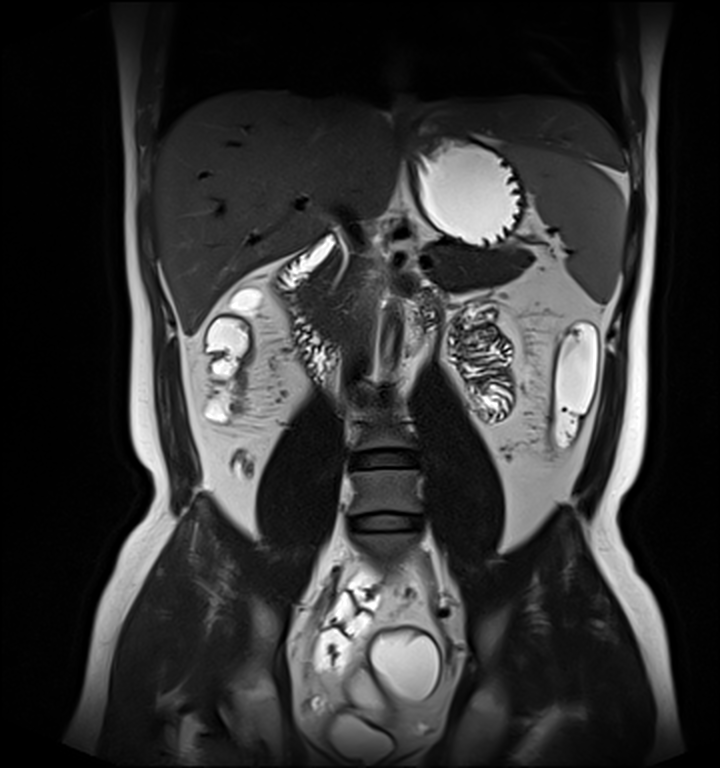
Bowel MRI (enterography), T2-weighted, coronal plane.
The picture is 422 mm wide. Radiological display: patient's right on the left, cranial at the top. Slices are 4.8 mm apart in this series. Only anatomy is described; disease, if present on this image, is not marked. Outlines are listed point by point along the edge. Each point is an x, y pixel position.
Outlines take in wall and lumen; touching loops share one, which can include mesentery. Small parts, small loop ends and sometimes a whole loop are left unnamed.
The slice passes through the stomach on the left side, the duodenum on both sides, the small intestine on both sides, the appendix on the right side, the ascending colon on the right side, the descending colon on the left side, the sigmoid colon and the rectum.
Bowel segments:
- Stomach: outline 444,134 469,136 493,146 509,160 521,180 527,204 523,217 515,231 497,247 476,249 442,235 422,219 414,203 408,183 408,160 416,148
- Duodenum: outline 326,232 335,232 339,243 325,265 309,278 299,294 301,305 313,325 343,350 333,379 327,385 320,385 298,365 286,314 270,282 276,268 286,258 309,248; outline 422,280 429,280 441,295 428,297 414,315 406,309 404,302 422,289
- Small intestine: outline 360,568 371,568 379,574 381,603 371,627 353,642 353,655 345,671 318,673 312,667 316,636 338,592; outline 442,294 445,296 441,300 445,319 435,329 420,327 416,314 428,298 439,298; outline 476,296 495,300 499,310 497,325 515,350 511,362 515,405 507,419 491,425 476,417 464,380 444,359 444,334 452,321 450,316
- Appendix: outline 234,450 245,450 253,462 253,475 249,479 228,471
- Ascending colon: outline 242,286 255,286 263,296 257,315 251,318 255,357 247,366 243,411 236,413 229,425 214,425 202,413 210,389 208,356 202,349 202,338 210,320 228,309 230,296
- Descending colon: outline 582,318 597,326 601,338 597,393 577,441 569,449 552,451 546,443 546,418 554,350 566,326
- Sigmoid colon: outline 402,624 427,630 443,654 437,687 425,703 415,707 404,707 392,699 362,659 364,640 374,630
- Rectum: outline 360,662 365,662 369,673 379,680 397,706 397,723 389,730 397,749 373,767 342,759 324,739 326,722 340,706 346,705 342,680